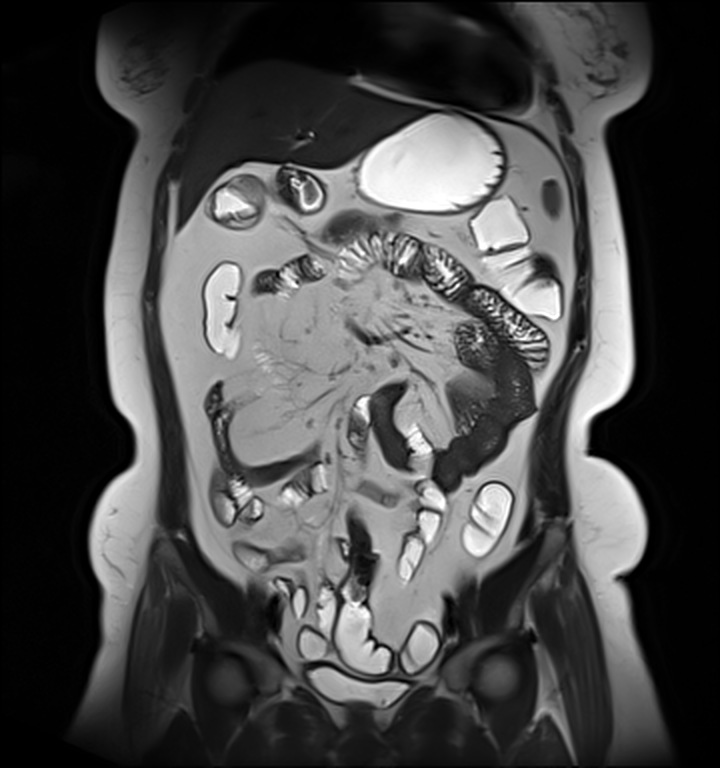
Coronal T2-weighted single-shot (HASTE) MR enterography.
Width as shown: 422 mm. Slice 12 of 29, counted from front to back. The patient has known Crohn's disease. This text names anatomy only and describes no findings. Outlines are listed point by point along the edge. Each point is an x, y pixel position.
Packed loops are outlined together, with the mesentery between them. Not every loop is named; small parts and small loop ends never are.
Stomach: outline 450,106 493,124 507,152 505,177 489,199 461,215 434,215 384,207 358,195 352,183 352,168 378,138 420,114 447,110.
Duodenum, 2 separate parts: outline 282,164 305,168 323,180 329,198 325,209 315,215 298,215 270,195 268,180; outline 380,304 387,304 391,308 392,320 407,316 409,321 402,323 395,329 388,329 385,333 372,331 370,329 370,314 379,312 378,306.
Jejunum/ileum, 7 separate parts: outline 218,380 223,382 221,399 233,412 229,424 233,447 244,464 259,466 289,458 307,450 310,444 317,444 317,455 308,459 305,465 321,460 329,474 329,487 316,493 303,507 284,507 278,501 278,494 282,486 302,469 298,467 277,483 253,488 255,495 263,500 263,517 257,523 238,521 231,527 220,525 208,502 212,486 224,479 224,470 214,455 210,420 204,413 204,398; outline 232,540 245,540 260,550 286,552 303,544 307,557 303,561 270,565 265,571 248,571 234,559 230,547; outline 300,254 309,254 317,260 325,277 304,283 289,297 250,295 252,278 260,270 277,268 286,258; outline 274,576 287,576 296,586 307,588 309,607 303,617 296,617 286,598 272,587; outline 320,574 325,574 333,584 335,613 329,632 329,651 321,661 312,661 298,653 296,632 304,624 318,627 314,598 318,593; outline 372,230 399,230 431,242 467,268 474,282 487,286 535,322 551,346 547,371 543,375 533,372 537,413 515,426 509,445 497,459 475,477 464,477 461,487 447,494 443,523 405,587 396,573 396,554 402,536 414,529 414,514 418,511 412,476 386,467 371,431 365,451 358,455 346,441 346,416 360,394 369,394 392,380 407,380 409,387 393,408 395,423 405,430 410,422 417,422 430,444 445,448 456,434 444,399 444,384 466,369 454,353 452,332 458,324 476,318 453,301 432,293 421,279 412,281 392,275 379,263 372,263 355,285 342,285 334,271 336,252 344,242; outline 364,480 399,492 401,505 386,509 358,495 354,490.
The transverse colon lies in 2 separate regions: outline 224,260 237,262 243,272 235,306 237,317 233,320 233,329 241,334 241,345 233,359 212,351 206,345 202,331 202,282 206,274; outline 236,172 259,176 267,190 259,223 243,231 216,223 204,213 210,190.
The descending colon is seen at outline 498,194 507,194 519,204 531,232 527,240 531,251 542,256 549,254 557,264 557,277 563,282 563,311 557,321 522,313 504,299 484,269 484,250 478,249 468,235 470,216.
The sigmoid colon appears in 2 parts: outline 350,510 367,528 369,549 377,556 367,592 367,605 373,614 371,637 385,644 393,654 406,641 410,626 418,620 427,620 435,626 441,638 441,651 433,663 417,675 403,671 389,675 360,675 344,667 332,649 330,632 336,615 334,588 344,575 346,560 352,555 348,537; outline 488,480 499,480 511,486 513,517 495,551 474,557 460,549 460,528 468,517 472,496.